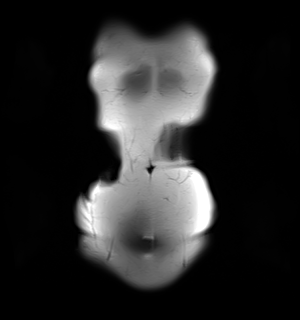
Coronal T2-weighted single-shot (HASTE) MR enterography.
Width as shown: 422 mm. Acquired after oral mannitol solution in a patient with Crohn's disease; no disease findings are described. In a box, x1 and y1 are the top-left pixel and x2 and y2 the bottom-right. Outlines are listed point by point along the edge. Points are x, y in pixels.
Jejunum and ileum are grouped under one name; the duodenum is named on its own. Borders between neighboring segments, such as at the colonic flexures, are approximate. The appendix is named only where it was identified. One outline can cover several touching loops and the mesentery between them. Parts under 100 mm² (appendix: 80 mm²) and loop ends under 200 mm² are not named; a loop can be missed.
This image shows no part of the stomach, small intestine, colon or rectum.